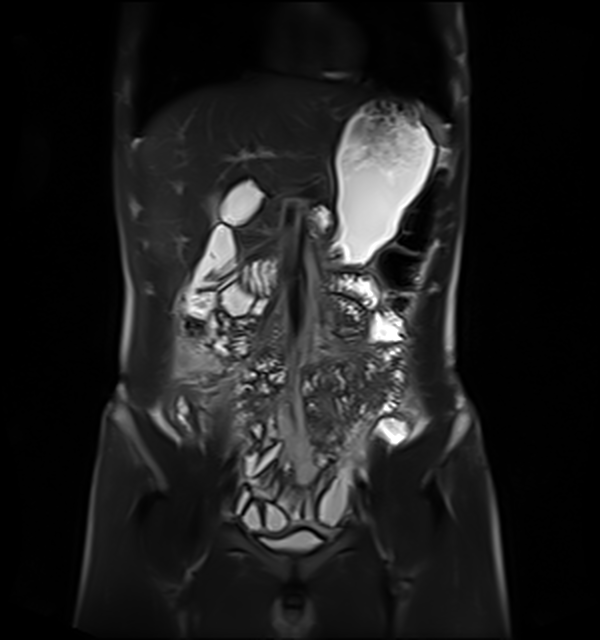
MR enterography, coronal T2-weighted HASTE.
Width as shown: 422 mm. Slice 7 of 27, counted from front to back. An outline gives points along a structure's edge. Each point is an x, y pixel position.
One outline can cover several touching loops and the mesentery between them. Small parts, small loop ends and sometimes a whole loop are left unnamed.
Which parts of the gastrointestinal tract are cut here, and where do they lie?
The stomach is seen at outline 372,96 397,96 413,102 437,142 437,159 423,193 405,212 395,241 384,247 367,267 360,269 334,263 326,236 334,227 334,142 346,116 360,102.
The duodenum appears in 3 parts: outline 244,176 253,176 259,182 265,190 265,201 243,225 230,227 218,219 218,202 226,188; outline 266,256 277,260 275,283 267,297 250,291 240,281 240,266 248,258; outline 318,202 325,204 327,211 333,214 333,227 321,239 310,239 304,220 310,215 310,208.
The small intestine (jejunum and ileum) lies in 2 separate regions: outline 178,396 183,396 191,404 189,419 197,426 197,431 191,437 182,437 174,431 174,412; outline 318,242 327,246 334,264 371,272 381,284 381,293 387,298 387,303 369,318 369,341 399,344 407,338 407,385 397,411 364,423 357,433 345,440 335,473 317,494 305,519 290,523 279,533 250,531 232,513 234,498 244,481 242,452 248,447 244,428 234,423 230,407 232,384 238,374 220,377 217,385 209,389 202,387 200,380 206,374 224,371 222,360 208,347 218,331 220,320 261,316 268,307 268,296 271,296 271,305 251,340 251,357 273,342 283,354 289,375 287,383 267,402 265,413 275,416 277,435 283,440 281,459 291,460 300,478 311,478 316,473 312,463 314,446 306,427 300,395 300,374 302,368 315,366 322,360 347,360 352,355 350,346 334,335 334,312 330,298 322,289 322,270 314,251.
The cecum is seen at outline 172,388 183,388 193,398 193,409 197,412 197,425 196,425 190,419 190,416 192,415 192,404 183,395 178,395 175,398 175,411 173,412 173,431 175,433 166,425 166,422 162,419 162,408 164,407 164,402 166,401 166,394.
Ascending colon: outline 202,250 205,250 209,265 217,276 217,309 205,322 203,335 199,339 190,339 178,331 176,306 180,288 200,259.
Transverse colon, 2 separate parts: outline 218,222 233,228 239,252 239,281 250,292 267,298 259,315 250,313 230,317 218,309 218,276 204,249 212,226; outline 424,196 435,208 435,229 433,243 419,268 417,289 411,294 405,312 407,337 399,343 374,343 370,341 370,318 376,310 389,304 392,297 374,271 376,260 384,248 396,241 406,212.
The sigmoid colon lies in 2 separate regions: outline 346,458 357,462 357,477 351,494 349,513 339,527 328,529 316,523 314,504 318,494 336,473 338,464; outline 394,412 409,412 413,418 413,429 405,441 390,447 379,439 370,439 368,432 374,422 380,416.